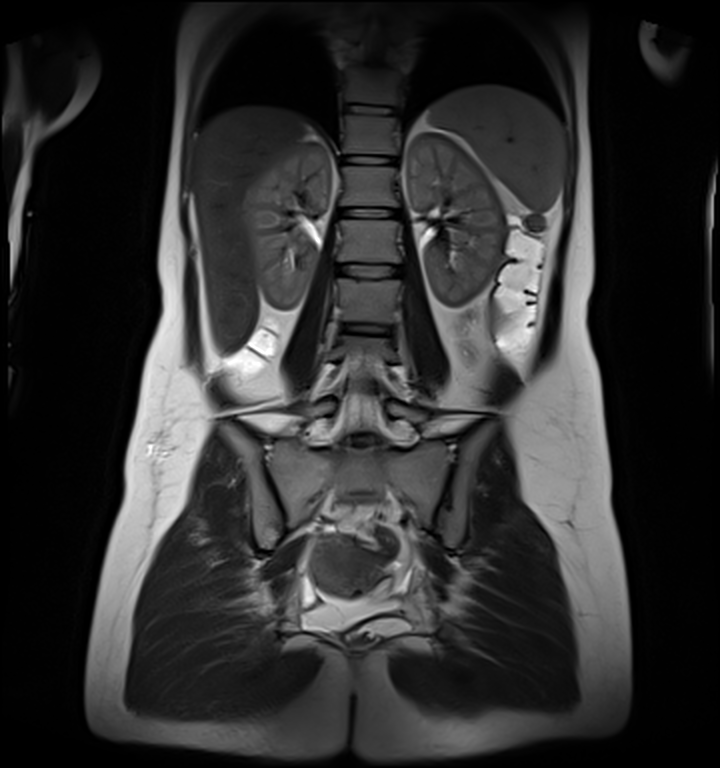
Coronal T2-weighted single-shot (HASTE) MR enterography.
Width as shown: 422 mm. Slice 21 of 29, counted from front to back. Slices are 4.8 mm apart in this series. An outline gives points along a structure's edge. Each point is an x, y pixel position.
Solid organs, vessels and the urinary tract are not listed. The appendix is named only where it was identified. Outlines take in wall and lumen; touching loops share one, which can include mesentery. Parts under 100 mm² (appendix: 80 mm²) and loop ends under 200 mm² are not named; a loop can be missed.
The ascending colon occupies outline 268,318 279,326 279,345 275,355 255,375 242,377 234,373 226,367 224,358 233,354.
The descending colon lies at outline 508,212 517,212 524,218 537,212 547,222 547,231 541,238 545,242 545,259 533,337 525,357 517,363 494,349 488,329 488,294 506,259 504,218.
The sigmoid colon occupies outline 368,524 383,524 395,536 397,553 389,561 378,557 378,540 364,533.
The rectum occupies outline 388,612 407,618 411,631 365,645 348,645 342,639 340,634 346,628 370,616.